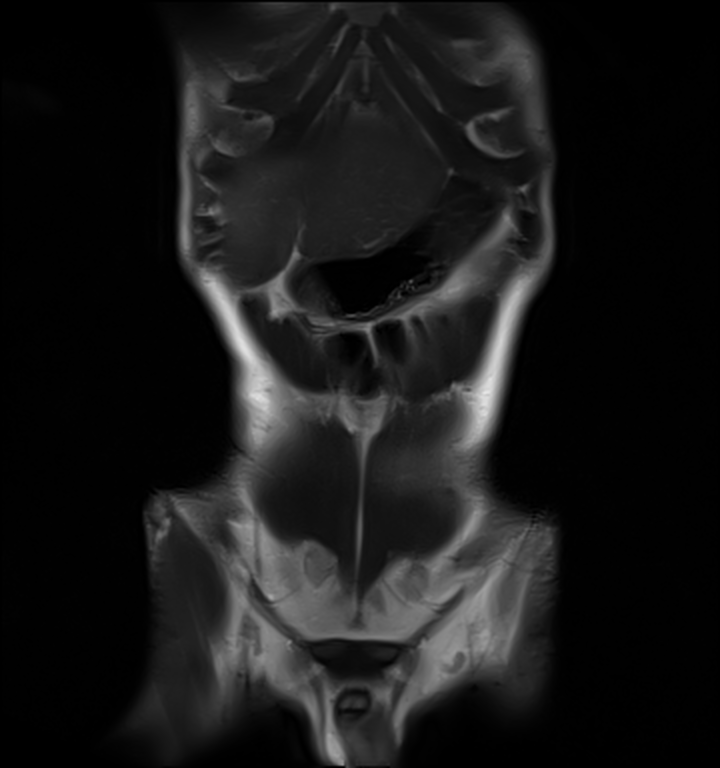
MR enterography, coronal T2-weighted HASTE.
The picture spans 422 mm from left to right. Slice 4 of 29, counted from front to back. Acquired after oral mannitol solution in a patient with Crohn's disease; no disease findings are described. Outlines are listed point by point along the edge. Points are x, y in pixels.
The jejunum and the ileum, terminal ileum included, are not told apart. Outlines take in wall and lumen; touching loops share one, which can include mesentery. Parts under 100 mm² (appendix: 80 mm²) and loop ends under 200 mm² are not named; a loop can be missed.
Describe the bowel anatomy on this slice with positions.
Seen on this image: the stomach on both sides, the small intestine (jejunum and ileum) and the transverse colon.
The stomach is seen at outline 458,174 470,180 478,176 491,178 505,200 505,209 471,251 449,266 445,279 435,289 402,301 371,321 312,315 301,303 290,299 286,268 294,258 322,250 363,250 400,228 411,230 419,226 426,210 448,195 450,182.
Small intestine (jejunum and ileum), 2 separate parts: outline 314,550 325,554 329,566 325,581 319,585 306,581 304,577 304,562; outline 412,564 423,570 423,593 417,599 408,597 398,587.
Transverse colon: outline 386,320 397,320 405,326 409,353 403,361 384,359 374,349 373,371 367,381 352,379 332,363 324,349 326,338 344,330 359,330 371,338 372,328.